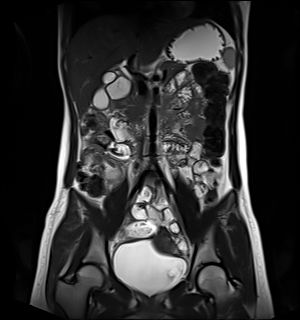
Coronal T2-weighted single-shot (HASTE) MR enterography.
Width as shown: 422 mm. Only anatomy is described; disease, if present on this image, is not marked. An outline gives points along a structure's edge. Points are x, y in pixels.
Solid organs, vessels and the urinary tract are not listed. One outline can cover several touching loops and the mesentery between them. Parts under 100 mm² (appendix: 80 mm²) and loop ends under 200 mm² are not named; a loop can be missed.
Seen on this image: the stomach on the patient's left, the duodenum on both sides of the midline, the jejunum/ileum on both sides of the midline, the cecum on the patient's right, the ascending colon on the patient's right, the transverse colon on the patient's left, the descending colon on the patient's left and the sigmoid colon.
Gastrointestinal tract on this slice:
- Stomach: outline 205,21 209,21 216,25 224,36 225,46 222,56 213,61 198,60 187,64 182,64 171,60 165,51 167,44 184,29
- Duodenum: outline 118,75 125,75 130,79 131,89 127,96 113,100 106,93 104,88 106,85 111,83; outline 139,120 142,120 145,128 136,138 134,136 130,135 126,121 136,122; outline 167,83 173,84 176,90 170,95 169,94 167,98 164,100 162,98 162,95 165,85
- Jejunum/ileum: outline 112,111 121,111 124,113 126,131 131,138 133,137 135,139 136,145 134,147 128,140 125,143 132,151 131,155 126,160 117,161 122,169 119,177 119,183 106,193 105,173 101,158 104,155 108,155 103,149 106,149 112,141 112,136 107,129 107,122 112,114; outline 156,181 164,181 166,184 168,207 180,227 182,236 188,241 188,256 180,253 174,253 172,251 176,245 174,243 174,240 170,237 170,232 164,225 161,224 156,229 155,234 150,237 131,237 125,231 126,225 135,220 130,214 130,210 135,203 136,196 144,186 156,188; outline 181,70 186,70 191,73 196,84 202,87 201,91 206,98 203,114 207,122 201,131 203,139 203,154 212,166 221,166 222,169 222,175 218,182 217,188 207,190 201,197 198,197 195,194 192,180 183,176 177,170 173,169 167,158 167,154 162,148 162,143 165,140 161,138 158,131 159,119 166,111 166,102 168,98 177,90 173,83 168,82, excluding the area inside outline 178,123 179,124 179,129 182,135 177,135 173,131 172,131 173,129 178,125
- Cecum: outline 81,157 100,158 102,169 100,174 104,178 104,193 102,196 92,197 87,192 79,190 76,174 79,170 79,159
- Ascending colon: outline 88,107 95,107 105,116 106,130 111,136 111,141 107,147 102,149 103,155 101,157 84,157 81,155 81,136 79,133 80,119
- Transverse colon: outline 212,83 220,83 228,88 224,147 223,154 220,157 221,165 213,165 211,163 211,159 208,158 204,153 203,131 208,122 205,115 205,107 207,105 208,98 204,95 202,88
- Descending colon: outline 199,61 209,61 217,66 219,71 226,71 228,74 229,84 226,85 222,82 212,82 203,86 198,85 191,71 191,68
- Sigmoid colon: outline 160,226 165,227 169,234 168,235 162,235 160,233 157,234 156,233 157,229; outline 212,190 216,190 217,196 215,198 215,202 209,207 205,208 205,205 203,203 205,194 207,191